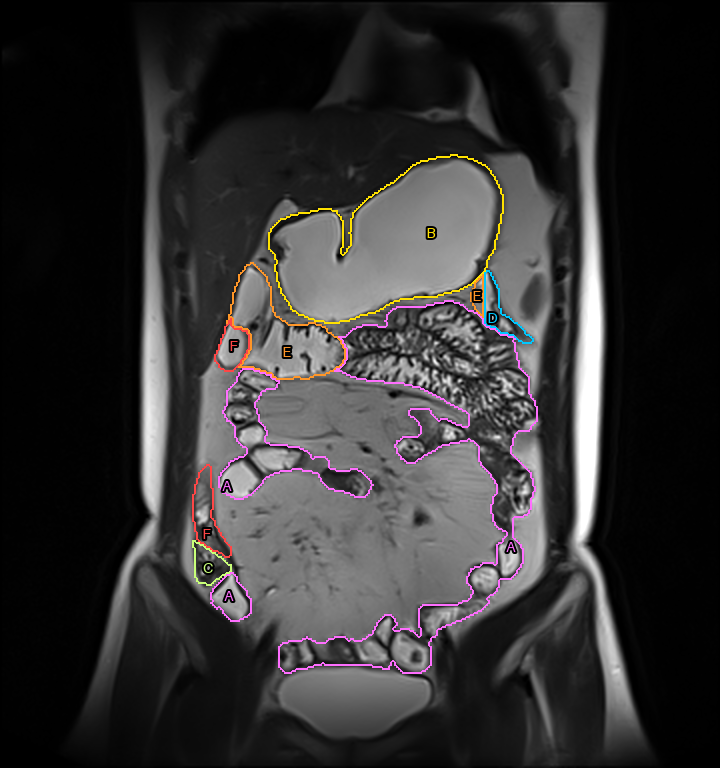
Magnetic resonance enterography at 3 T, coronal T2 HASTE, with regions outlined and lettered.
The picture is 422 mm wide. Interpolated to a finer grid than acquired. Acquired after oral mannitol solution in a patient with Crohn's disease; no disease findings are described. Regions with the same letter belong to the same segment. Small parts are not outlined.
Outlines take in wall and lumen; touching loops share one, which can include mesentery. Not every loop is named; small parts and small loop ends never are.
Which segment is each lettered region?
A: small intestine
B: stomach
C: cecum
D: descending colon
E: transverse colon
F: ascending colon